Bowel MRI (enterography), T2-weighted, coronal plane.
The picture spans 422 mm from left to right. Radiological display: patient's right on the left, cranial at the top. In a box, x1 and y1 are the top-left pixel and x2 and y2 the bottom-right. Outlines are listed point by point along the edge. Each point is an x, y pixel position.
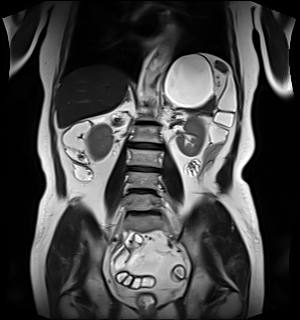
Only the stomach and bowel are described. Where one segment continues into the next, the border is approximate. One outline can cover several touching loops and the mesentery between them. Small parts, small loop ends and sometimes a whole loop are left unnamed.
Stomach: box x1=162 y1=54 x2=213 y2=107.
Small bowel, 2 separate parts: outline 130,232 139,234 143,238 143,242 140,246 132,250 130,257 123,268 117,272 110,265 110,257 116,246 122,243 127,234; box x1=184 y1=158 x2=202 y2=176.
The ascending colon is seen at outline 98,116 102,116 103,119 93,125 84,138 84,152 89,161 88,166 92,170 93,176 89,181 80,181 73,174 73,163 64,151 61,142 61,135 73,124.
Descending colon: outline 229,74 232,75 233,81 236,86 237,107 234,113 233,124 229,128 226,142 214,159 213,164 198,181 198,175 202,168 203,162 202,154 209,143 208,129 212,122 213,115 217,110 218,98 225,86 225,81.
The sigmoid colon appears in 2 parts: box x1=115 y1=271 x2=156 y2=289; box x1=170 y1=264 x2=186 y2=282.
The rectum occupies box x1=136 y1=292 x2=156 y2=309.